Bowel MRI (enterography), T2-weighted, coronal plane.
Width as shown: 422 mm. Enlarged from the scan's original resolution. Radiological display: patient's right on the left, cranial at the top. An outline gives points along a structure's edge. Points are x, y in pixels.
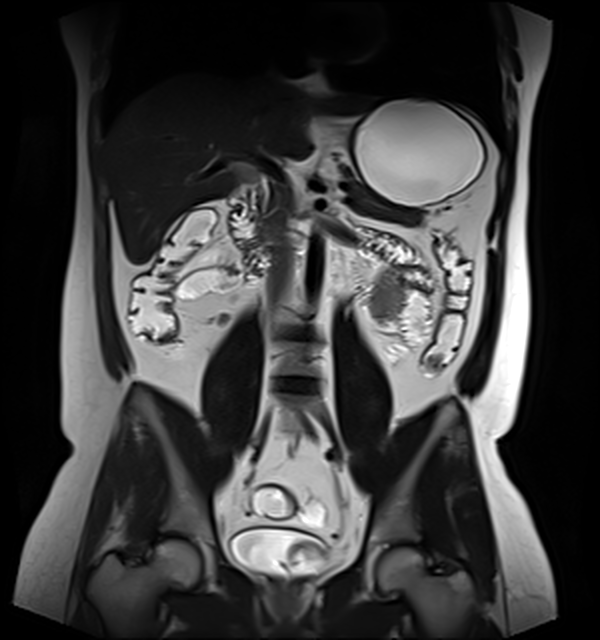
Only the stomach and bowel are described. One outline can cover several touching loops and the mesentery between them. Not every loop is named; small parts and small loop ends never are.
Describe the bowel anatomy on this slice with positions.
Stomach: outline (400, 96) (439, 100) (463, 114) (479, 130) (485, 142) (487, 159) (483, 173) (467, 189) (441, 203) (416, 207) (394, 203) (364, 183) (352, 161) (354, 128) (378, 104).
The duodenum is seen at outline (256, 184) (261, 184) (265, 190) (257, 237) (267, 246) (273, 263) (265, 279) (250, 283) (244, 281) (242, 250) (228, 233) (226, 216) (230, 209) (228, 198) (242, 186).
The small intestine (jejunum and ileum) lies in 2 separate regions: outline (224, 236) (231, 238) (231, 245) (239, 252) (243, 281) (235, 289) (221, 295) (210, 291) (197, 299) (176, 297) (176, 282) (172, 279) (172, 274) (191, 260) (200, 248); outline (356, 226) (373, 226) (403, 238) (421, 252) (423, 263) (435, 280) (429, 335) (397, 361) (386, 355) (388, 338) (378, 331) (378, 326) (380, 322) (396, 317) (400, 307) (400, 286) (390, 268) (383, 263) (379, 267) (358, 267) (361, 281) (373, 286) (365, 307) (360, 307) (356, 290) (352, 287) (352, 262) (358, 257) (356, 250) (360, 243) (354, 231).
The ascending colon is seen at outline (172, 232) (209, 234) (209, 241) (171, 274) (175, 282) (173, 309) (179, 318) (177, 337) (181, 343) (140, 339) (130, 333) (126, 321) (130, 280) (150, 267) (162, 242).
The transverse colon lies at outline (200, 206) (211, 206) (219, 212) (219, 223) (211, 239) (207, 231) (176, 233) (174, 228) (180, 220).
The descending colon lies at outline (434, 230) (449, 232) (463, 253) (473, 260) (473, 287) (465, 333) (455, 359) (439, 375) (424, 377) (418, 358) (432, 339) (434, 322) (442, 309) (442, 296) (446, 291) (444, 272) (432, 253).
The sigmoid colon lies at outline (260, 484) (281, 484) (297, 496) (300, 504) (306, 496) (321, 502) (325, 508) (325, 525) (319, 529) (310, 529) (302, 523) (299, 513) (283, 521) (256, 515) (250, 509) (248, 500) (254, 488).